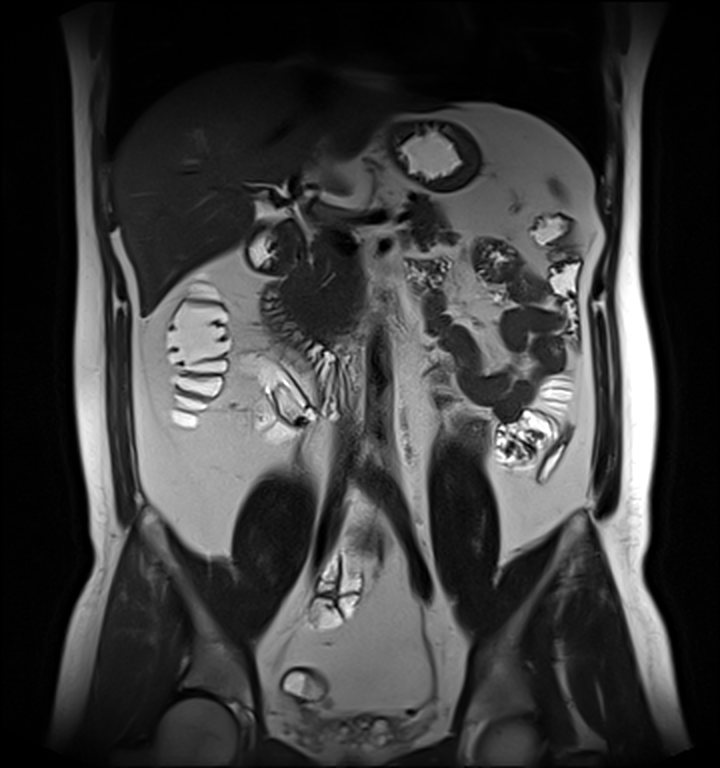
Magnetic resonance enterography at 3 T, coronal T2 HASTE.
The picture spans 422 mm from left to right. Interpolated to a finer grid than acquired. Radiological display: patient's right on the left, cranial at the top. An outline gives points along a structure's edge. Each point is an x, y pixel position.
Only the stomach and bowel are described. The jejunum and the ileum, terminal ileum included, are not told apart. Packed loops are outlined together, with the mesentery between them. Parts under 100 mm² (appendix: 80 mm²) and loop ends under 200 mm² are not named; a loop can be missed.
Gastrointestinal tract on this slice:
- Stomach: outline (278, 222) (291, 240) (289, 265) (275, 275) (256, 273) (244, 261) (244, 244) (258, 226); outline (424, 118) (459, 124) (477, 142) (483, 163) (467, 185) (455, 191) (434, 191) (408, 179) (392, 163) (388, 153) (390, 128) (398, 122)
- Duodenum: outline (284, 218) (297, 220) (307, 244) (305, 257) (287, 272) (281, 282) (281, 297) (287, 309) (304, 332) (326, 346) (344, 340) (359, 344) (361, 389) (353, 419) (332, 421) (322, 413) (314, 372) (299, 361) (282, 357) (262, 323) (258, 309) (260, 290) (290, 265) (292, 257) (290, 234) (280, 223)
- Jejunum/ileum: outline (244, 352) (263, 354) (296, 378) (307, 380) (313, 386) (313, 403) (319, 417) (291, 439) (279, 443) (264, 439) (254, 427) (254, 414) (264, 401) (264, 394) (258, 382) (240, 369) (238, 358); outline (338, 552) (349, 554) (359, 564) (363, 589) (355, 613) (343, 625) (320, 631) (308, 621) (308, 604) (326, 560); outline (476, 238) (497, 238) (511, 244) (527, 267) (545, 280) (551, 294) (549, 305) (557, 302) (563, 316) (565, 373) (571, 380) (573, 395) (559, 418) (557, 439) (540, 451) (531, 465) (521, 469) (500, 465) (489, 443) (480, 443) (456, 423) (456, 414) (465, 412) (489, 420) (493, 430) (496, 418) (489, 407) (476, 405) (466, 397) (455, 379) (441, 387) (430, 381) (428, 370) (440, 350) (436, 338) (426, 331) (426, 294) (414, 291) (410, 285) (416, 274) (428, 271) (430, 260) (451, 260) (451, 269) (441, 286) (445, 313) (456, 324) (465, 326) (477, 342) (483, 371) (489, 374) (515, 366) (522, 376) (527, 376) (534, 367) (532, 358) (527, 353) (516, 355) (508, 351) (498, 333) (498, 320) (512, 304) (494, 303) (470, 265) (470, 246)
- Ascending colon: outline (198, 274) (205, 274) (221, 294) (229, 312) (227, 329) (233, 345) (227, 354) (229, 367) (223, 376) (221, 393) (199, 414) (197, 427) (182, 429) (170, 419) (170, 410) (176, 405) (170, 381) (174, 368) (166, 359) (164, 332) (174, 308)
- Descending colon: outline (538, 212) (563, 212) (575, 220) (573, 241) (583, 260) (577, 294) (579, 353) (574, 353) (564, 339) (564, 312) (548, 287) (548, 254) (528, 233) (530, 220); outline (566, 422) (573, 424) (573, 435) (549, 479) (538, 483) (536, 470) (544, 454) (560, 437)
- Sigmoid colon: outline (292, 666) (309, 666) (321, 672) (329, 684) (327, 695) (315, 703) (298, 703) (284, 695) (278, 682)